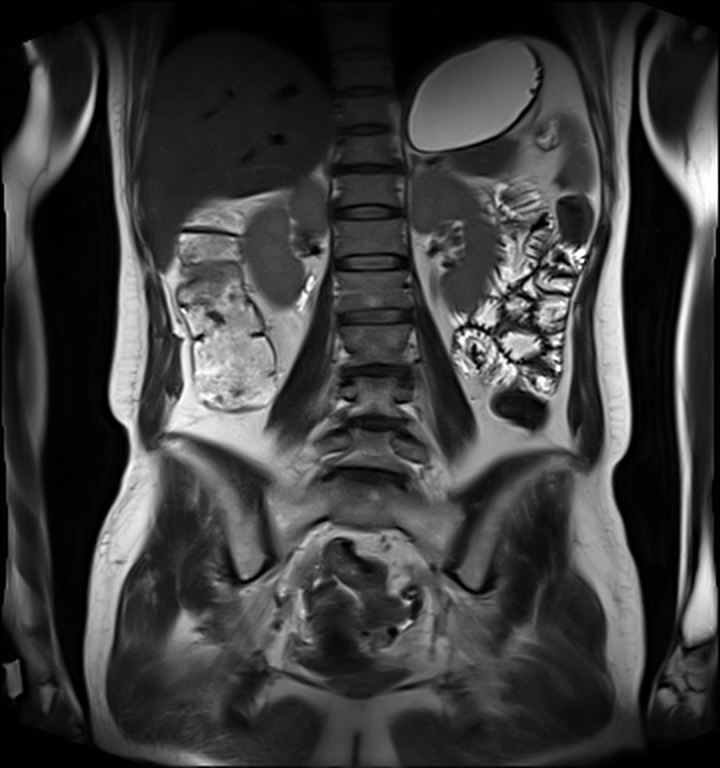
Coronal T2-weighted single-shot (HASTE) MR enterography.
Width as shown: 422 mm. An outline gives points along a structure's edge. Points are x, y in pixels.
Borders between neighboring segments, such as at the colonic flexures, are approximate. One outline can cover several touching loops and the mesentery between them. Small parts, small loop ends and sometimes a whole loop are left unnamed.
The slice passes through the stomach on the patient's left, the small bowel on the patient's left, the ascending colon on the patient's right, the descending colon on the patient's left, the sigmoid colon and the rectum.
{"stomach": "outline 504,34 527,38 541,58 543,83 531,109 513,129 493,141 447,153 412,149 404,135 404,114 422,76 444,56", "small bowel": "outline 498,182 519,182 535,188 557,220 559,239 568,248 587,248 587,261 571,300 563,375 551,395 540,395 527,385 490,385 483,375 464,375 452,359 452,316 458,312 469,314 484,299 498,261 498,226 488,211 490,192", "ascending colon": "outline 214,206 227,208 239,222 239,249 231,259 239,266 245,295 263,310 265,329 277,356 273,399 263,407 241,413 226,413 198,399 200,394 190,367 188,326 180,321 172,297 174,288 190,279 180,267 178,238 190,220", "descending colon": "outline 506,390 529,390 540,400 545,400 549,404 549,419 545,427 528,429 492,413 490,402; outline 554,112 563,114 565,121 559,130 557,147 548,151 538,147 536,132 546,116; outline 562,196 583,196 595,210 593,225 581,247 568,247 560,239 556,202", "sigmoid colon": "outline 334,536 349,538 358,554 385,564 387,587 383,597 391,601 364,601 328,569 324,561 324,546", "rectum": "outline 380,670 407,670 407,673 373,691 336,691 330,685 336,676 369,676; outline 390,598 403,608 403,621 395,627 368,627 364,621 366,608 380,602 391,602"}